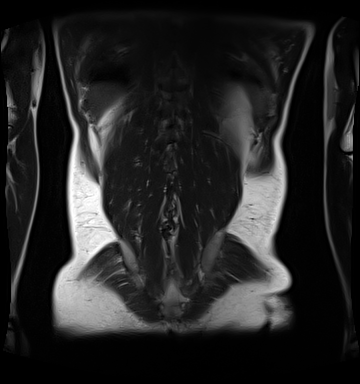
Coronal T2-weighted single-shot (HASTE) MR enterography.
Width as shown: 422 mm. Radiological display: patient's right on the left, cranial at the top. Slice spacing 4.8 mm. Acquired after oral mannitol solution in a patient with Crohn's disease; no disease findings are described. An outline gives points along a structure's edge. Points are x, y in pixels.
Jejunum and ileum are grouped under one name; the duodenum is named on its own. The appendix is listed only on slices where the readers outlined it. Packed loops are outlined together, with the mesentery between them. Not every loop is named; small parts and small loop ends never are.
No stomach, small bowel, colon or rectum is identified on this slice.